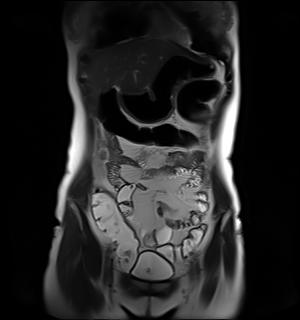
Bowel MRI (enterography), T2-weighted, coronal plane: 4 slices, ordered from front to back.
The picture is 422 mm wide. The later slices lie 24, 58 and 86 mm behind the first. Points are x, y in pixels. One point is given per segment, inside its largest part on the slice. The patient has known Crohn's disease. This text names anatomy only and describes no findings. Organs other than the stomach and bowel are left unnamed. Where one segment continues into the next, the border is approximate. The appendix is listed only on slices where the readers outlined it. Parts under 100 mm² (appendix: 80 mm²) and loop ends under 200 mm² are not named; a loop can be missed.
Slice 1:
Stomach (146, 107), jejunum/ileum (120, 199), cecum (106, 218), ascending colon (101, 197), transverse colon (165, 135), descending colon (195, 236), sigmoid colon (169, 251).
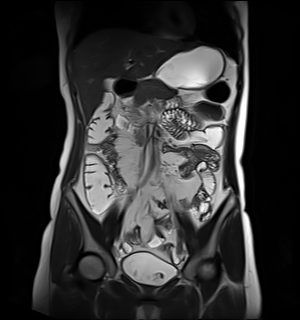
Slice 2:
Stomach (196, 69), duodenum (138, 134), jejunum/ileum (203, 207), cecum (99, 211), ascending colon (97, 182), transverse colon (209, 109), descending colon (203, 217), sigmoid colon (166, 247).
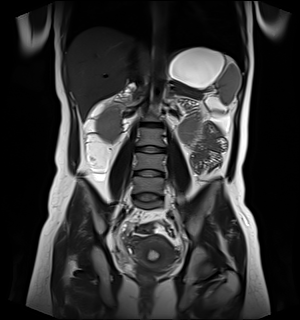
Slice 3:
Stomach (199, 68), duodenum (122, 98), jejunum/ileum (222, 140), ascending colon (98, 153), transverse colon (223, 121), descending colon (213, 104), sigmoid colon (169, 230), rectum (147, 279).
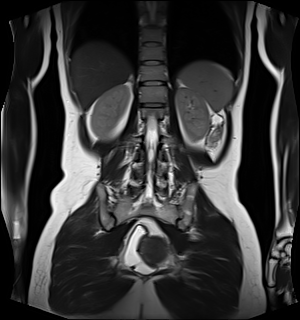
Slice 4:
Descending colon (214, 135), rectum (132, 258).
Course from stomach to rectum: stomach (slices 1, 2 and 3); duodenum (slices 2 and 3); jejunum/ileum (slices 1, 2 and 3); cecum (slices 1 and 2); ascending colon (slices 1, 2 and 3); transverse colon (slices 1, 2 and 3); descending colon (slices 1, 2, 3 and 4); sigmoid colon (slices 1, 2 and 3); rectum (slices 3 and 4).